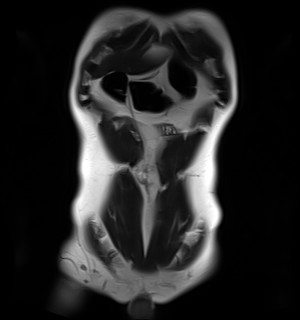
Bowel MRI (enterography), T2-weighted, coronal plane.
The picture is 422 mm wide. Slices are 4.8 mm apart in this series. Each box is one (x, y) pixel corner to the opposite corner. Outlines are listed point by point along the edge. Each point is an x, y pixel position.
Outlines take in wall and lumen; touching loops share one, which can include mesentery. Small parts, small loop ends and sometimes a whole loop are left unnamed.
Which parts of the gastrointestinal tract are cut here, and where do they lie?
This slice shows the small intestine and the transverse colon on both sides of the midline.
The small intestine occupies box (158, 123) to (177, 135).
The transverse colon lies in 2 separate regions: outline 113,71 123,72 126,75 129,83 131,81 151,82 165,95 171,98 173,104 169,108 157,113 138,111 133,106 128,86 124,104 113,99 100,87 101,79 106,74; box (168, 58) to (196, 100).